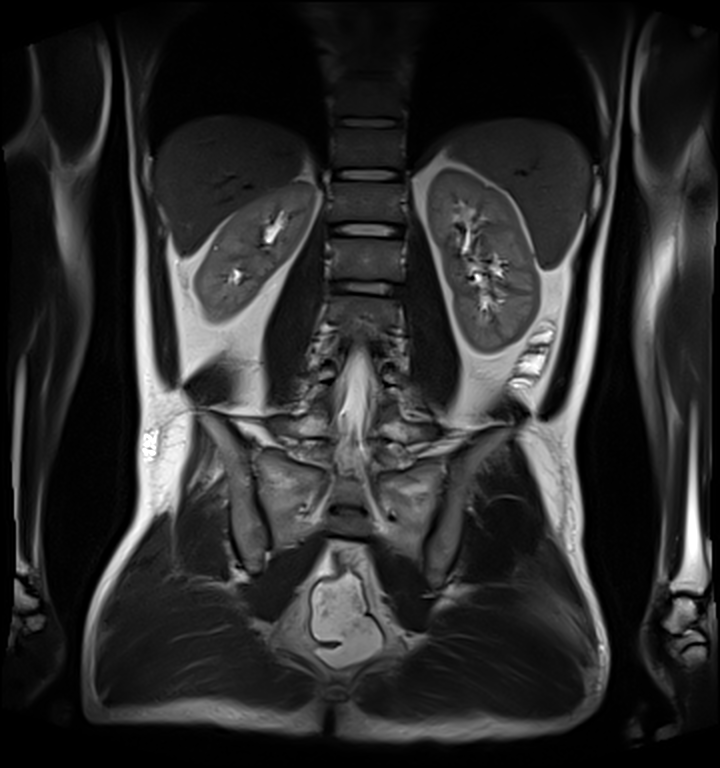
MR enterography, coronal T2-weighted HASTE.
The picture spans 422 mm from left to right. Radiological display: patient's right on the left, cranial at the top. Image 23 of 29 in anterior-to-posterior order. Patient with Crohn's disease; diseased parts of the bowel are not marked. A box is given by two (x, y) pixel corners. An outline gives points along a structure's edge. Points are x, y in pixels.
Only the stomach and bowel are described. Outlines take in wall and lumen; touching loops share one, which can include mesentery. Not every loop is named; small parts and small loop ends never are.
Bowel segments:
- Descending colon: outline (548, 312) (553, 314) (557, 329) (541, 377) (525, 389) (504, 391) (502, 384) (526, 338)
- Rectum: box (306, 574)-(387, 671)